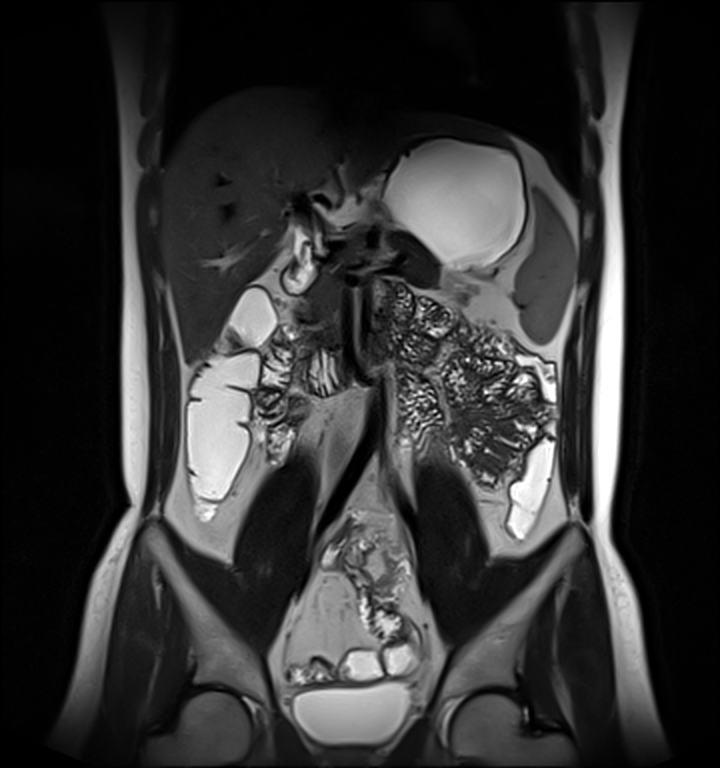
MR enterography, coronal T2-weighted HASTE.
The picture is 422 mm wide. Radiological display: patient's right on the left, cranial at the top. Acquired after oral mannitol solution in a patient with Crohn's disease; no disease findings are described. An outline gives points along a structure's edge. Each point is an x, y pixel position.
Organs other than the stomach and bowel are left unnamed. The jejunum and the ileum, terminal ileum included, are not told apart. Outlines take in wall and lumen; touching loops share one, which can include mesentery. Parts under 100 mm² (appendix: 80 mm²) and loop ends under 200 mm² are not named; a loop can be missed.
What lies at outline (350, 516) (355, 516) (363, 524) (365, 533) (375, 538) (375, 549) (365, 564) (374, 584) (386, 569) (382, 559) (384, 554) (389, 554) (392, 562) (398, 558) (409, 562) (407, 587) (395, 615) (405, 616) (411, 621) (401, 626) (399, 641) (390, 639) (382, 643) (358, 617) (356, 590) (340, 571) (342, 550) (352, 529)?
Small bowel.
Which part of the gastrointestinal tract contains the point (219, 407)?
Ascending colon.
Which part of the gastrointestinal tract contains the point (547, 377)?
Descending colon.
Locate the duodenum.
Outline (300, 234) (307, 234) (315, 240) (313, 251) (319, 275) (307, 293) (301, 297) (288, 297) (278, 285) (278, 274) (290, 261) (292, 242); outline (318, 346) (331, 348) (351, 370) (347, 385) (329, 397) (318, 397) (304, 391) (298, 381) (300, 358) (305, 358); outline (398, 282) (421, 296) (415, 315) (397, 353) (388, 353) (381, 363) (374, 363) (369, 369) (360, 369) (354, 360) (362, 352) (368, 353) (368, 332) (374, 327) (376, 310) (384, 305) (384, 294).
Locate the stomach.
Outline (434, 136) (511, 144) (523, 160) (529, 202) (525, 233) (509, 253) (485, 269) (446, 269) (413, 237) (398, 229) (380, 207) (382, 184) (396, 158) (410, 146).
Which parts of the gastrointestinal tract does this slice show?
Seen on this image: the stomach, the duodenum on both sides of the midline, the small bowel on both sides of the midline, the ascending colon to the right of the midline, the descending colon to the left of the midline and the sigmoid colon.